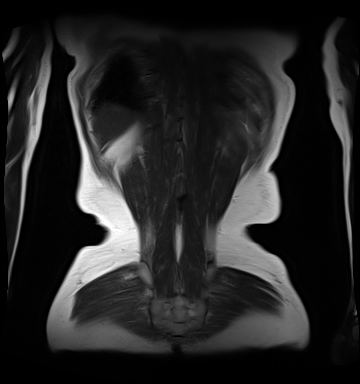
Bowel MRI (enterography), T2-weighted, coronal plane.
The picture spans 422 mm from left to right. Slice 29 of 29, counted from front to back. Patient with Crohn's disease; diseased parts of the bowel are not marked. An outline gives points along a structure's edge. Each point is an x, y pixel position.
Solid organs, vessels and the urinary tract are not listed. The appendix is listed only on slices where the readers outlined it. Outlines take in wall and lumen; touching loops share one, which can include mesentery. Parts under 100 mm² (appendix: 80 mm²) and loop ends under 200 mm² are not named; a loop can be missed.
This image shows no part of the stomach, small intestine, colon or rectum.